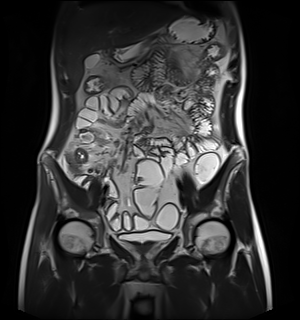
Coronal T2-weighted MRI of the abdomen and pelvis (MR enterography).
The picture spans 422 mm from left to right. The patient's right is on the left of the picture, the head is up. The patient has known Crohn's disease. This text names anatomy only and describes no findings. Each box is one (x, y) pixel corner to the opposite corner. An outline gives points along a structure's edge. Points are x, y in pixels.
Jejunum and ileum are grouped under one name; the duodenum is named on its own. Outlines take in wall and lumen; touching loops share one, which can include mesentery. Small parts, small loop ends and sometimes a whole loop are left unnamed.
This slice shows the stomach on both sides, the small intestine on both sides, the cecum on the right side, the ascending colon on the right side, the transverse colon on the left side, the descending colon on the left side and the sigmoid colon.
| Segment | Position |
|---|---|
| stomach | box (105, 41) to (151, 63); box (167, 15) to (216, 44) |
| small intestine | outline 110,165 112,165 111,177 119,192 117,212 120,214 123,211 127,211 130,215 137,213 142,218 149,222 147,228 141,230 128,231 122,229 119,231 114,231 111,229 105,218 104,207 106,194 105,190 101,186 99,178 96,176 93,178 88,189 77,185 73,181 73,178 76,175 87,174 89,169 100,167 104,172; outline 161,36 165,36 167,39 167,60 181,70 187,83 182,87 174,86 168,98 162,101 156,99 155,103 150,103 144,110 136,116 133,121 127,125 112,124 106,121 102,127 97,130 97,133 109,133 110,140 98,138 92,143 82,143 77,137 78,131 75,127 75,120 80,109 84,106 85,99 89,96 106,94 112,88 120,85 128,86 135,95 138,91 130,81 130,72 134,65 138,64 151,53 154,43, minus the area inside outline 123,102 126,102 126,105 125,106 124,106 122,104 and outline 123,114 123,118 121,118 121,116; box (75, 148) to (87, 163); outline 209,63 216,64 219,69 218,77 213,86 215,107 211,116 213,125 212,136 220,141 218,148 214,151 205,150 181,166 174,167 166,174 157,160 147,157 138,159 132,152 132,140 134,135 140,132 144,127 152,126 152,130 148,136 153,138 166,137 170,139 174,136 180,137 192,133 193,130 189,127 193,125 192,119 181,108 180,104 187,98 195,98 196,91 194,84 200,75 201,70 199,66 |
| cecum | outline 67,153 72,154 73,161 77,164 80,169 79,172 75,173 68,169 68,163 65,157 65,154 |
| ascending colon | box (83, 74) to (103, 95) |
| transverse colon | box (198, 42) to (226, 65) |
| descending colon | box (194, 152) to (220, 183) |
| sigmoid colon | box (132, 158) to (166, 221); box (155, 202) to (181, 231) |